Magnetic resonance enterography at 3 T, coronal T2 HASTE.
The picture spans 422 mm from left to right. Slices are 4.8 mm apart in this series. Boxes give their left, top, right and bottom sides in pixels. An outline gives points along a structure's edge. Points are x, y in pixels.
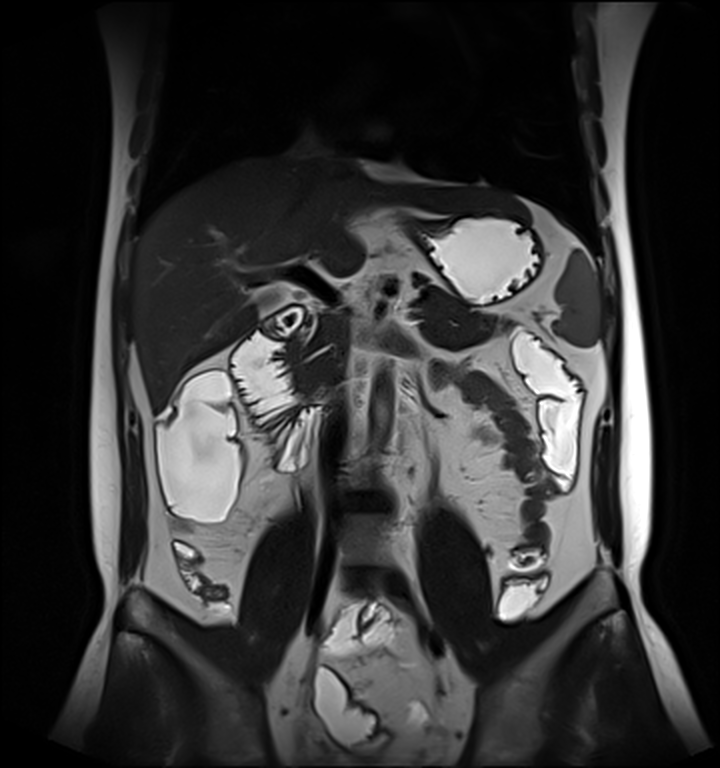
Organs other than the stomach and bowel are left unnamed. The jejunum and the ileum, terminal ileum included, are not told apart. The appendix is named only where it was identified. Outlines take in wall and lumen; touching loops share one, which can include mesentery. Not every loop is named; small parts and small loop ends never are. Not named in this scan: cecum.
This slice shows the stomach on the left side, the duodenum on the right side, the small bowel on both sides, the ascending colon on the right side, the descending colon on the left side, the sigmoid colon and the rectum.
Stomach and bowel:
- Stomach: box left=408, top=212, right=545, bottom=307
- Duodenum: outline (292, 302) (303, 304) (309, 318) (307, 327) (287, 344) (293, 383) (304, 402) (325, 402) (327, 415) (309, 463) (295, 473) (278, 473) (272, 467) (268, 438) (252, 427) (240, 403) (228, 373) (228, 354) (266, 316)
- Small bowel: outline (172, 538) (193, 544) (203, 554) (201, 571) (210, 582) (229, 582) (229, 613) (214, 613) (197, 595) (186, 589) (170, 551); box left=320, top=600, right=397, bottom=659; outline (432, 360) (443, 360) (462, 370) (485, 372) (515, 400) (517, 409) (529, 422) (531, 435) (539, 446) (539, 461) (559, 494) (547, 504) (545, 512) (551, 543) (549, 557) (541, 569) (531, 573) (512, 573) (508, 569) (508, 552) (522, 539) (518, 510) (524, 499) (524, 484) (511, 471) (500, 467) (499, 445) (484, 445) (476, 437) (476, 428) (489, 424) (490, 414) (464, 403) (455, 385) (441, 389) (430, 385) (426, 370)
- Ascending colon: box left=152, top=368, right=247, bottom=527
- Descending colon: box left=496, top=568, right=551, bottom=621; outline (516, 328) (533, 332) (563, 356) (567, 367) (583, 380) (587, 390) (581, 416) (579, 471) (575, 487) (567, 495) (556, 493) (550, 472) (540, 461) (536, 396) (526, 389) (510, 359) (510, 340)
- Sigmoid colon: box left=312, top=666, right=351, bottom=691
- Rectum: box left=310, top=692, right=393, bottom=759